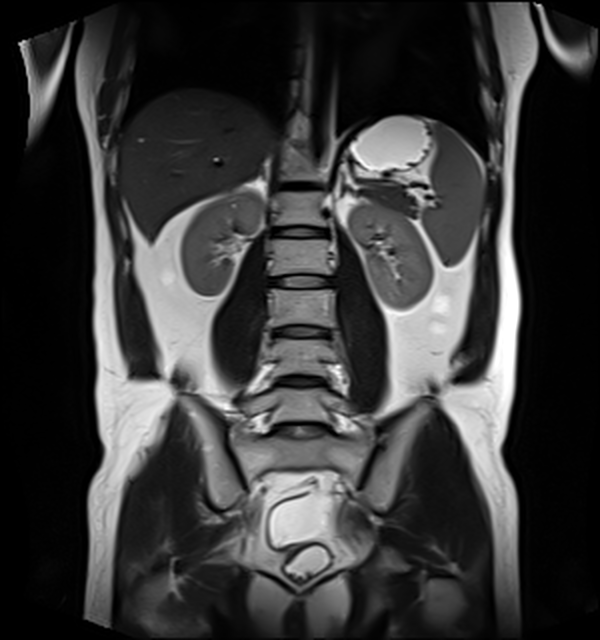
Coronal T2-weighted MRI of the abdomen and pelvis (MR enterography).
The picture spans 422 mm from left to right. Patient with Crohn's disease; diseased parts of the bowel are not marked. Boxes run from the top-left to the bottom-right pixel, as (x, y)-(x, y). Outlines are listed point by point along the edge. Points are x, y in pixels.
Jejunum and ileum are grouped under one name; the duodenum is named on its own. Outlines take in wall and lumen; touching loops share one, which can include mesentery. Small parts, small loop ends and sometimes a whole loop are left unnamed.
The slice passes through the stomach on the patient's left, the descending colon on the patient's left and the rectum.
The stomach is seen at box (346, 112)-(433, 173).
The descending colon lies at box (430, 296)-(451, 331).
Rectum: box (264, 488)-(335, 585).